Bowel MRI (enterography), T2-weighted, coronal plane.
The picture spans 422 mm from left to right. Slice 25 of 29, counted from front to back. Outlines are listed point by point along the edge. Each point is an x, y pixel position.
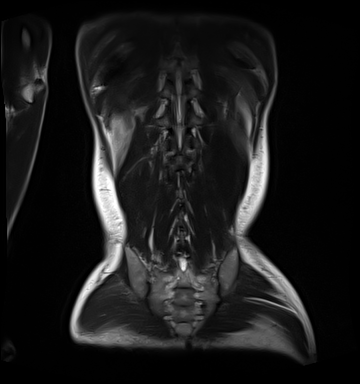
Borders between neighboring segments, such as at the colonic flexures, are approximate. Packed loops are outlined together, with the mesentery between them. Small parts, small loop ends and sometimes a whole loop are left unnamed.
This image shows no part of the stomach, small intestine, colon or rectum.